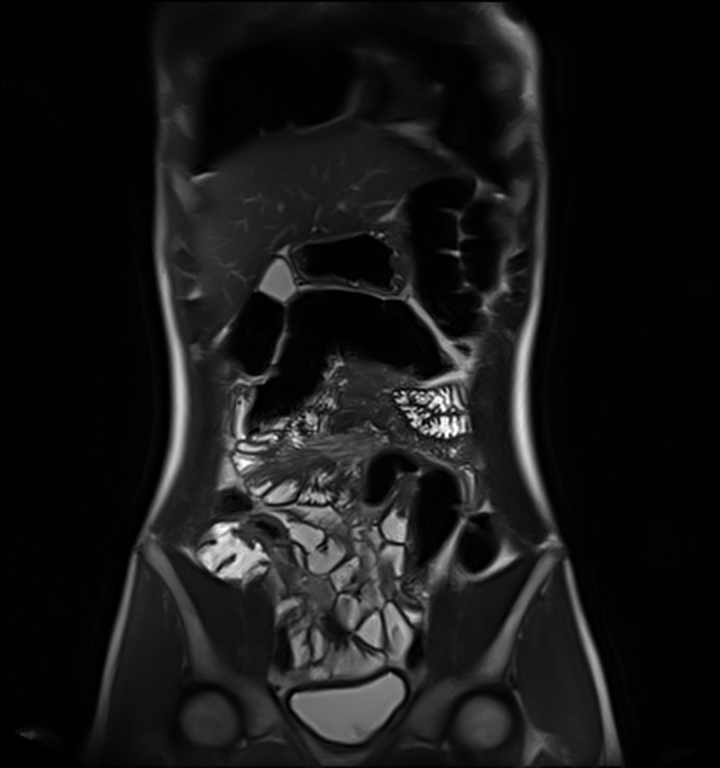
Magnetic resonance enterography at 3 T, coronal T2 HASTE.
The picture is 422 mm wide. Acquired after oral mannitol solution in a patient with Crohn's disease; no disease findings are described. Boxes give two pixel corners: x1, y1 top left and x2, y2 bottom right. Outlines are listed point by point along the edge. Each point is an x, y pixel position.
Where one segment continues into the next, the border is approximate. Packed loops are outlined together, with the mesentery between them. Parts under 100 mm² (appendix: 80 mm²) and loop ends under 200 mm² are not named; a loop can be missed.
{"stomach": "box x1=288 y1=224 x2=411 y2=295", "small intestine (jejunum and ileum)": "outline 338,358 361,360 367,362 368,368 385,366 420,388 446,382 465,384 477,450 473,465 481,505 468,509 458,470 423,451 386,445 361,429 345,433 322,431 307,442 308,460 329,458 361,464 365,470 361,497 365,503 360,501 357,509 368,520 382,513 402,472 415,474 413,485 417,491 409,512 411,563 422,580 429,576 431,586 425,619 417,626 405,653 390,657 377,675 361,681 314,683 290,661 286,620 278,613 278,600 282,597 280,576 266,557 262,542 242,529 252,514 266,508 248,495 242,478 230,463 230,452 236,442 281,426 307,406 324,387, not counting the area inside outline 304,574 323,578 329,584 333,599 327,613 308,613 306,598 296,591 298,578", "cecum": "outline 222,520 243,522 239,527 255,536 263,546 265,559 247,570 249,579 224,581 208,573 194,559 192,546 198,534", "ascending colon": "outline 228,486 235,486 249,498 251,511 247,519 222,519 200,533 212,519 214,496", "transverse colon": "outline 460,176 471,176 479,184 459,224 459,257 467,283 483,296 485,327 479,335 465,341 450,341 435,332 455,371 435,381 412,381 379,363 338,357 301,409 236,439 230,433 228,399 230,386 236,380 232,375 234,368 220,353 220,342 248,294 263,292 287,302 302,290 365,292 388,300 407,300 423,316 412,297 414,264 408,253 402,210 420,186", "descending colon": "box x1=460 y1=200 x2=503 y2=297", "sigmoid colon": "outline 382,450 411,450 455,474 463,500 463,519 478,512 491,516 499,540 499,555 491,567 468,575 452,565 452,550 464,525 462,519 431,564 427,579 420,577 414,567 410,519 418,474 402,471 391,497 383,505 372,507 362,497 368,464"}